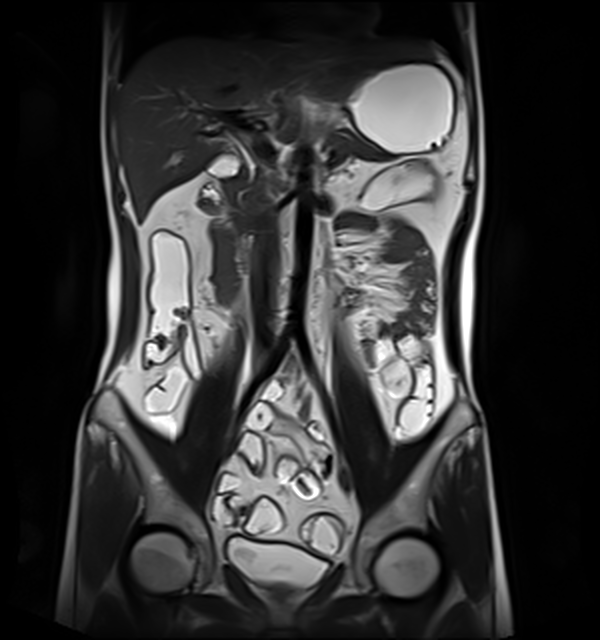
Coronal T2-weighted single-shot (HASTE) MR enterography.
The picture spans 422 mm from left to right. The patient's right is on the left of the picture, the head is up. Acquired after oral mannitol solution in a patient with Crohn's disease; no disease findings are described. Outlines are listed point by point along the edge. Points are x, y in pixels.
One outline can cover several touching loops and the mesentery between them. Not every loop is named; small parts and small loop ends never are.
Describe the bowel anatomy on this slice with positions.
Seen on this image: the stomach on the left side, the duodenum on the right side, the small intestine (jejunum and ileum) on both sides, the cecum on the right side, the ascending colon on the right side, the transverse colon on the left side, the descending colon on the left side and the sigmoid colon on both sides.
The stomach is seen at outline 414,60 439,64 451,74 457,90 455,129 441,151 390,157 352,127 344,111 344,100 360,80 376,70.
The duodenum lies in 2 separate regions: outline 208,182 213,182 221,192 223,196 221,205 214,203 207,197 198,199 200,188; outline 230,146 237,146 241,150 245,167 233,179 216,181 208,175 206,166 218,152 223,152.
The small intestine (jejunum and ileum) lies in 6 separate regions: outline 192,324 197,334 203,371 199,379 190,379 187,382 177,407 171,412 177,424 177,433 170,437 152,421 142,405 142,396 164,375 168,366 178,359 178,354 174,354 182,345; outline 202,198 221,206 223,215 217,221 229,224 233,232 233,265 243,278 243,289 235,303 229,307 218,303 216,290 208,281 210,272 214,271 214,244 208,235 208,226 214,220 207,211 196,205; outline 224,470 239,476 241,485 237,491 251,502 241,527 222,527 210,515 216,482; outline 272,378 281,380 285,386 275,407 298,424 302,423 300,410 305,408 307,419 319,422 325,441 333,452 333,471 325,480 319,497 311,501 304,501 287,487 282,487 272,473 274,462 282,454 291,454 300,462 304,461 292,438 246,429 244,425 250,408; outline 346,210 374,216 399,216 419,228 433,250 437,282 435,331 427,340 431,347 426,343 421,350 421,363 411,372 411,391 403,399 392,399 384,393 378,376 366,365 358,344 362,336 373,338 376,335 376,324 380,320 391,322 398,312 408,307 406,298 398,289 400,270 406,264 384,263 378,259 382,244 388,237 385,229 373,233 362,233 357,229 336,231 334,220; outline 346,288 361,290 363,294 363,307 349,315 344,315 336,303 338,296.
Cecum: outline 154,340 165,342 173,355 161,365 142,369 142,344.
The ascending colon occupies outline 156,228 167,228 181,234 191,252 191,327 177,351 172,351 165,341 159,339 146,341 146,280 150,269 148,238.
The transverse colon lies at outline 410,158 425,158 437,170 435,185 425,199 385,211 364,211 358,207 356,198 374,174.
The descending colon is seen at outline 426,344 431,348 435,372 433,413 419,433 407,439 396,439 396,410 412,391 412,372 422,363 420,356.
Sigmoid colon, 3 separate parts: outline 246,430 257,432 265,440 267,459 261,477 252,475 246,462 236,453 238,438; outline 262,494 271,496 283,508 285,529 265,537 248,535 242,531 242,522 250,504; outline 316,512 331,512 343,520 345,535 339,553 322,555 300,539 298,526 304,518.